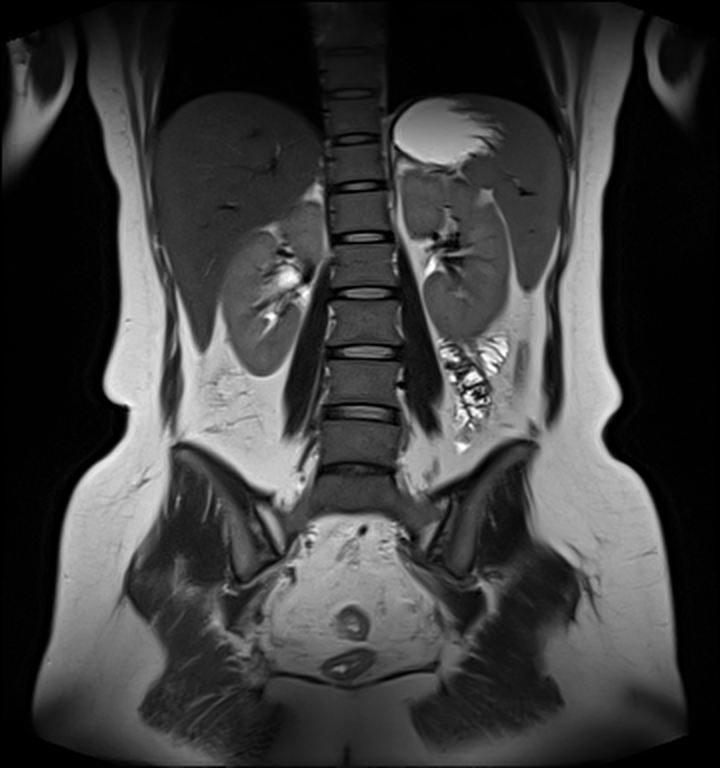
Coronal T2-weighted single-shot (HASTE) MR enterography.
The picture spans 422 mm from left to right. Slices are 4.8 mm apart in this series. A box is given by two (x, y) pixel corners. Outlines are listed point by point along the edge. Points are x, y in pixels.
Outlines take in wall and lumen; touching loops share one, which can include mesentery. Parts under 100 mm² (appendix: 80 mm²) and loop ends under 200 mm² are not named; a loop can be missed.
Stomach: box (390, 96)-(507, 169).
Small intestine: outline (488, 330) (509, 336) (507, 361) (497, 375) (489, 378) (493, 401) (487, 419) (473, 436) (469, 449) (458, 455) (452, 427) (456, 390) (442, 375) (436, 338) (443, 334) (448, 340) (461, 340) (479, 350) (476, 340).
Rectum, 2 separate parts: box (318, 648)-(375, 679); box (332, 604)-(369, 641).